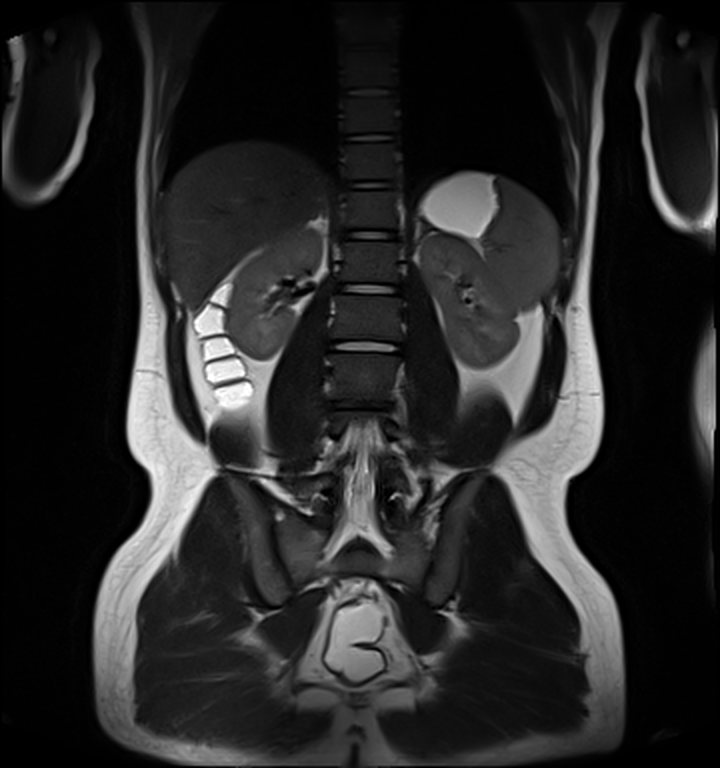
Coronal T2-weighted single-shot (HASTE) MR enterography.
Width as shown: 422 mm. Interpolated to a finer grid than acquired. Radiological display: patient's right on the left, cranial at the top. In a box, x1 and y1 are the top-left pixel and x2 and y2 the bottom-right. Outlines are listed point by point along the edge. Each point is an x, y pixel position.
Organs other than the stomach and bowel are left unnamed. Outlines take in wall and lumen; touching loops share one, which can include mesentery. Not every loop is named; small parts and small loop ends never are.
This slice shows the stomach to the left of the midline, the ascending colon to the right of the midline and the rectum.
Stomach: box x1=418 y1=170 x2=499 y2=239.
The ascending colon is seen at outline 224,278 231,278 233,286 225,312 225,329 253,384 249,403 237,411 226,411 218,405 204,379 200,342 192,331 192,316.
Rectum: box x1=320 y1=596 x2=387 y2=687.